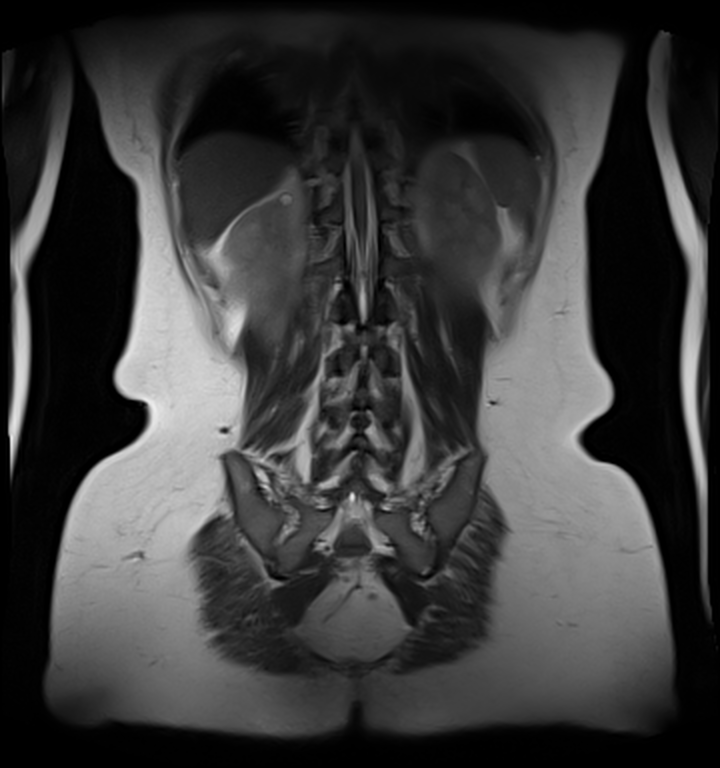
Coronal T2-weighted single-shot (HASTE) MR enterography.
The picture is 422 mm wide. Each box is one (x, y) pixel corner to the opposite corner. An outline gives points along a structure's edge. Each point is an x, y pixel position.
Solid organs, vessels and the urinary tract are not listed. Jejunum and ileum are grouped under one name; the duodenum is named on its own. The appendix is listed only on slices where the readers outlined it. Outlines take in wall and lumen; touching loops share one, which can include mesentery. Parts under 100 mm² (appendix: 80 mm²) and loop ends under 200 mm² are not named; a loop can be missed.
None of the segments from stomach to rectum is seen here.